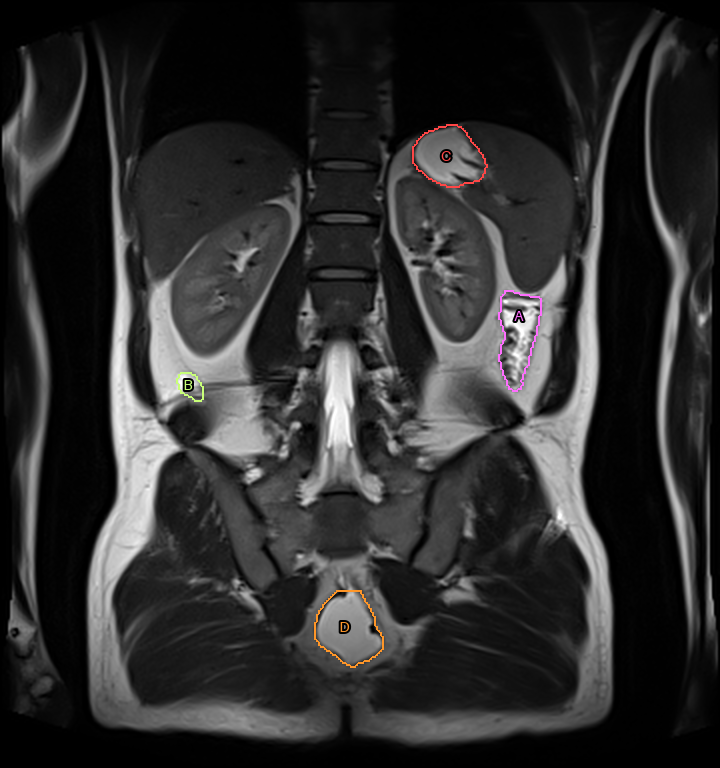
Bowel MRI (enterography), T2-weighted, coronal plane, with lettered outlines.
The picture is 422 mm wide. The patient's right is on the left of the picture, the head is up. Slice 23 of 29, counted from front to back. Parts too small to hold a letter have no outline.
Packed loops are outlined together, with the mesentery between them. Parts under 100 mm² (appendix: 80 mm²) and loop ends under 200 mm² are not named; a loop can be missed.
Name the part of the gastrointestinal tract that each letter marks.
A: descending colon
B: ascending colon
C: stomach
D: rectum